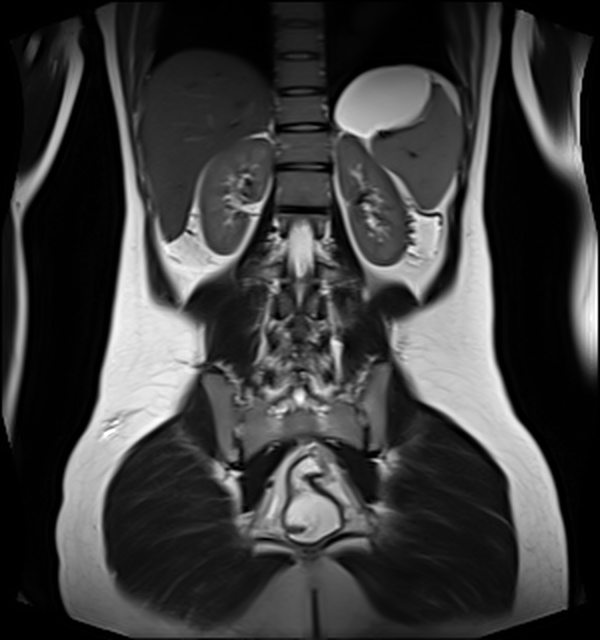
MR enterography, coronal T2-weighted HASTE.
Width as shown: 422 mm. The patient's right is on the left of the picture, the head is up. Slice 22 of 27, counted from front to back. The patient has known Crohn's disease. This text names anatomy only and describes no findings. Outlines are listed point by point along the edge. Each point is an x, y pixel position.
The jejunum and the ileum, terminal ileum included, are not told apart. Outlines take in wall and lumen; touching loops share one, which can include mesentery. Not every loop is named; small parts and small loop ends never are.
Seen on this image: the stomach on the left side, the ascending colon on the right side, the descending colon on the left side and the rectum.
The stomach is seen at outline 386,64 417,64 429,72 433,85 423,113 409,127 380,131 371,137 358,137 342,131 332,117 340,92 364,70.
Ascending colon: outline 188,228 195,230 199,245 205,248 209,256 207,267 198,269 193,275 168,261 170,246.
The descending colon lies at outline 410,208 426,214 439,212 443,218 437,251 419,267 408,265 406,255.
Rectum: outline 304,454 315,454 329,464 329,475 317,481 341,502 345,518 345,525 337,533 315,545 290,541 280,521 280,512 286,501 286,470.